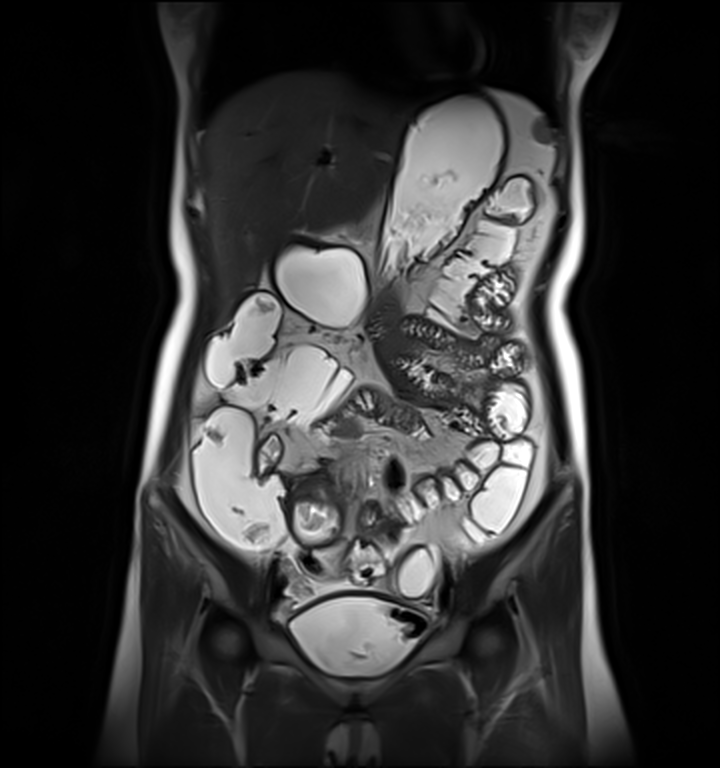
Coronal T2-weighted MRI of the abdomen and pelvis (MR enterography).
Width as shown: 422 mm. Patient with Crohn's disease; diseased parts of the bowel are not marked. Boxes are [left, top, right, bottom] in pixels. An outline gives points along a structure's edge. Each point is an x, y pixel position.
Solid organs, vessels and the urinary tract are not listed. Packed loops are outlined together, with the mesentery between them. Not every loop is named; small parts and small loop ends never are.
Seen on this image: the stomach on both sides of the midline, the small intestine (jejunum and ileum) on both sides of the midline, the cecum to the right of the midline, the ascending colon to the right of the midline, the transverse colon on both sides of the midline, the descending colon to the left of the midline and the sigmoid colon.
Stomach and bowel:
- Stomach: box [268, 234, 371, 329]; outline 456,92 481,92 505,116 509,130 505,169 447,249 423,269 382,287 376,281 378,226 404,128 422,108
- Small intestine (jejunum and ileum): outline 276,430 285,442 283,459 256,479 252,475 256,446 270,432 277,434; outline 508,264 519,272 519,287 511,302 513,331 509,337 521,340 527,348 529,363 521,377 533,402 533,413 523,433 499,450 499,461 481,478 475,491 421,520 423,529 415,547 407,557 390,565 383,577 367,585 352,585 345,577 318,583 300,573 296,556 302,546 288,531 284,513 284,498 290,489 284,479 286,470 295,470 302,476 318,470 331,474 333,491 347,504 347,523 341,533 351,540 356,535 358,508 364,500 377,498 382,504 389,504 405,496 418,474 451,466 472,439 465,433 444,429 433,409 420,407 433,432 425,443 393,427 378,427 363,439 334,437 327,445 314,441 308,433 310,426 327,416 354,386 369,384 390,391 364,331 370,306 384,288 397,288 401,292 397,305 402,312 425,312 440,326 473,338 480,326 466,315 470,296 488,274
- Cecum: box [190, 470, 287, 551]
- Ascending colon: box [188, 394, 259, 479]
- Transverse colon: outline 256,288 273,292 283,306 280,348 306,340 315,342 353,372 353,389 307,431 283,423 266,423 257,413 228,399 204,377 202,362 208,340 226,327 238,302; outline 510,174 531,176 537,209 529,221 519,226 511,261 488,273 471,292 465,315 477,322 479,331 470,337 432,319 426,313 426,298 440,264 462,245 472,229 484,198
- Descending colon: outline 522,436 531,438 535,444 535,461 531,471 510,465 502,459 502,448
- Sigmoid colon: box [384, 456, 407, 495]; outline 500,458 510,466 531,472 523,503 509,527 465,555 444,557 431,597 406,599 394,595 386,587 390,570 407,558 416,544 441,544 458,529 468,498